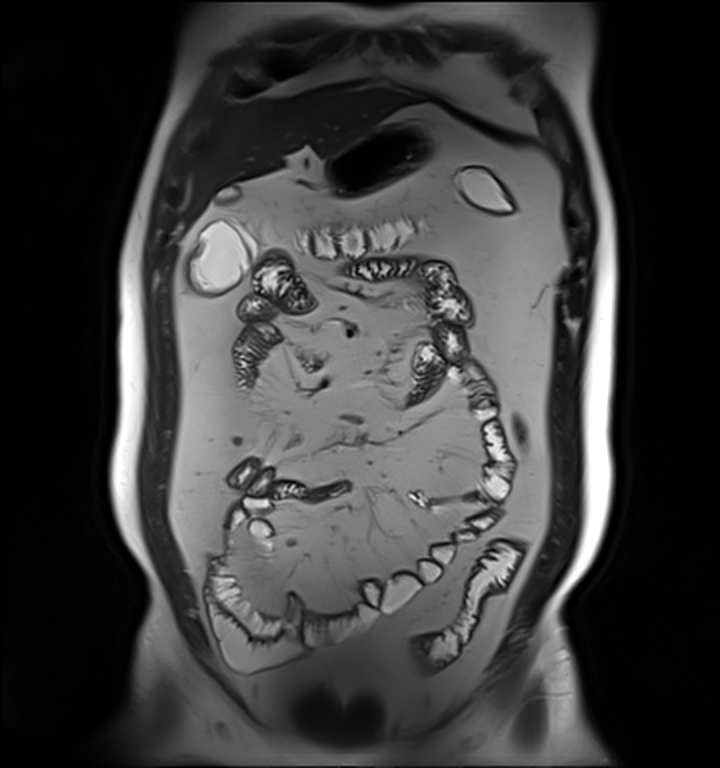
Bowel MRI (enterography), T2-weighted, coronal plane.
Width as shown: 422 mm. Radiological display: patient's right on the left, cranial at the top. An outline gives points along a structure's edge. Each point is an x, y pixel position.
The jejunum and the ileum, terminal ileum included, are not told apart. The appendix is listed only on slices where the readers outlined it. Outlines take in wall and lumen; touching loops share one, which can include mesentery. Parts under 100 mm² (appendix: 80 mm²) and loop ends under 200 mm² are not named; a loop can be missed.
This slice shows the stomach, the small bowel on both sides of the midline, the ascending colon to the right of the midline, the transverse colon on both sides of the midline, the descending colon to the left of the midline and the sigmoid colon to the left of the midline.
The stomach lies at outline 392,122 421,126 435,144 431,159 373,193 359,197 332,195 324,179 326,160.
The small bowel appears in 3 parts: outline 406,254 449,262 457,283 473,304 475,323 467,332 469,351 497,386 507,443 517,458 513,489 503,504 505,515 475,541 462,543 441,579 426,585 399,611 380,615 365,633 320,645 269,669 249,675 236,673 220,657 208,625 202,588 206,556 219,554 226,547 222,522 230,504 242,495 224,481 228,470 240,460 257,456 264,464 275,466 278,476 308,486 344,478 353,484 349,493 315,505 297,499 278,501 267,514 275,528 275,547 271,551 264,551 243,525 229,534 227,567 237,578 243,597 266,614 282,611 288,590 297,592 310,610 320,614 351,610 360,601 358,582 362,578 383,580 398,570 413,570 432,542 447,540 466,516 480,509 477,503 456,501 439,513 430,513 406,497 410,490 423,490 430,496 469,492 480,483 486,461 480,422 470,413 466,394 457,383 444,381 437,393 423,403 407,409 400,407 412,385 410,358 414,346 426,337 428,316 420,315 418,290 401,279 360,285 366,282 352,283 343,275 336,275 336,268 344,261 338,256; outline 272,248 289,254 295,271 315,296 317,307 303,315 280,313 275,318 283,341 259,364 255,385 242,391 236,387 232,363 232,344 242,329 236,306 252,291 256,260; outline 292,342 309,348 318,356 327,352 329,359 323,362 319,371 306,373 300,365 298,354 290,349.
The ascending colon occupies outline 196,238 217,240 221,249 239,262 243,279 237,287 221,295 194,295 186,289 184,262 196,245.
The transverse colon lies in 3 separate regions: outline 212,220 235,222 238,228 249,232 259,242 257,259 249,271 242,271 240,262 222,249 217,239 200,237 200,230; outline 398,216 411,218 414,222 421,216 423,225 415,237 393,251 368,251 363,255 322,259 302,251 294,239 294,234 302,228 313,230 336,222 373,224; outline 470,164 487,166 509,188 517,202 513,215 496,217 482,213 460,197 452,176 460,166.
Descending colon: outline 514,410 519,410 525,416 525,423 529,426 531,449 527,453 522,453 516,447 510,421 510,414.
The sigmoid colon is seen at outline 492,538 511,538 518,550 527,550 525,561 509,589 487,600 483,617 463,653 441,671 422,671 410,653 410,640 437,632 454,621 470,568.